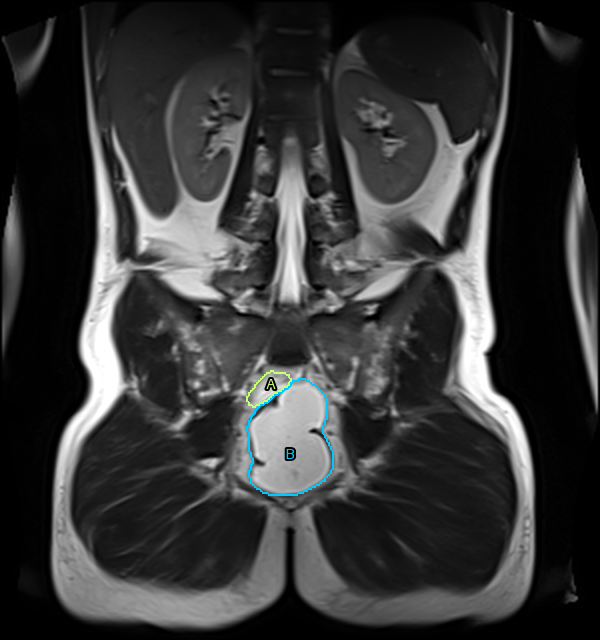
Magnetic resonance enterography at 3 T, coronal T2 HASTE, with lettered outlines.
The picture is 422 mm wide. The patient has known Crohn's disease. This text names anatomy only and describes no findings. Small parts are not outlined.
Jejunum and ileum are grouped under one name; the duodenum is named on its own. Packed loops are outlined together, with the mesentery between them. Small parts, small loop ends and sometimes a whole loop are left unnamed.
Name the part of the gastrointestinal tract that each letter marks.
A: sigmoid colon
B: rectum